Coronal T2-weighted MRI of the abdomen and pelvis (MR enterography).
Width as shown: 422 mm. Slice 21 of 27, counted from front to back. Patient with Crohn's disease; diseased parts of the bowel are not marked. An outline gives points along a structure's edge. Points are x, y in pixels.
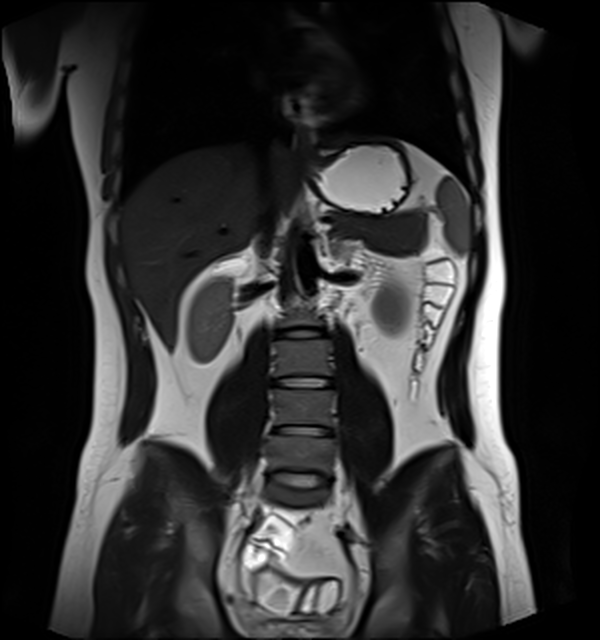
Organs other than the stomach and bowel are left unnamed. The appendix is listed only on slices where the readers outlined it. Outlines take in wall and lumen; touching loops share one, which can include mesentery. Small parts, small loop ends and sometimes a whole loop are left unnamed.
This slice shows the stomach, the duodenum to the right of the midline, the small bowel, the descending colon to the left of the midline and the sigmoid colon.
Stomach: outline 358,142 391,142 405,152 413,183 407,199 395,211 379,217 342,211 324,203 310,189 308,180 320,164.
The duodenum occupies outline 234,256 243,256 244,258 247,258 247,261 249,262 247,273 244,273 243,275 232,275 222,269 224,260 233,258.
Small bowel: outline 268,514 279,514 293,524 293,541 283,563 266,563 250,573 240,565 238,550.
The descending colon occupies outline 430,246 439,246 445,250 455,264 457,279 455,295 435,334 433,345 425,354 425,367 419,374 419,393 412,399 408,395 410,380 414,375 412,358 422,335 422,256.
The sigmoid colon occupies outline 262,566 283,570 296,578 337,576 343,582 343,595 337,609 331,615 276,615 262,609 254,599 252,583 252,574.